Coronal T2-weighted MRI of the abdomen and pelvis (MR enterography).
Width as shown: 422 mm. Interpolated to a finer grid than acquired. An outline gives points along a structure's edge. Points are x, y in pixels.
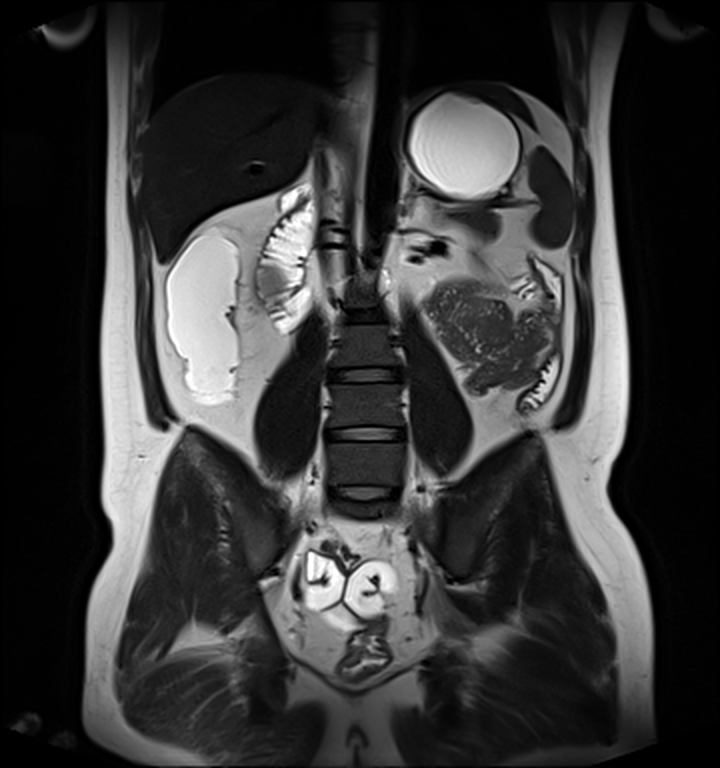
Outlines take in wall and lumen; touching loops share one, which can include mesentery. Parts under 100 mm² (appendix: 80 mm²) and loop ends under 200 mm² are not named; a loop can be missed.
The slice passes through the stomach on the patient's left, the duodenum on the patient's right, the small intestine on both sides of the midline, the ascending colon on the patient's right, the descending colon on the patient's left, the sigmoid colon and the rectum.
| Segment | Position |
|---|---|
| stomach | outline 442,90 477,96 515,120 523,153 517,171 501,191 479,199 452,199 426,183 408,163 402,147 406,124 426,100 |
| duodenum | outline 302,180 311,180 319,210 315,243 307,258 311,303 295,324 295,331 286,335 272,329 266,309 266,300 276,295 280,280 273,271 258,275 256,270 264,238 278,217 274,209 278,192 |
| small intestine | outline 310,548 335,558 346,574 364,560 383,558 393,566 399,587 393,593 381,594 381,613 371,619 364,617 359,629 338,631 300,603 302,556; outline 520,274 533,276 541,290 541,313 551,328 549,345 539,356 529,383 517,389 492,387 481,397 470,395 464,387 468,370 446,349 436,322 428,315 430,298 444,282 454,286 479,282 487,286 492,296 503,298 519,310 522,304 508,291 508,282 |
| ascending colon | outline 218,222 243,232 235,306 239,365 231,401 204,405 186,387 184,364 166,335 162,284 166,270 186,240 200,226 |
| descending colon | outline 530,252 535,252 557,270 565,282 561,320 563,365 551,397 539,409 520,415 516,411 516,398 534,385 552,337 552,328 542,313 542,290 526,259 |
| sigmoid colon | outline 324,540 337,540 345,544 352,554 359,556 359,561 348,569 335,557 324,555 324,552 320,551 |
| rectum | outline 378,614 389,616 385,639 391,648 393,661 361,683 346,683 334,671 344,655 346,638 350,632 362,627 364,618 371,620 |